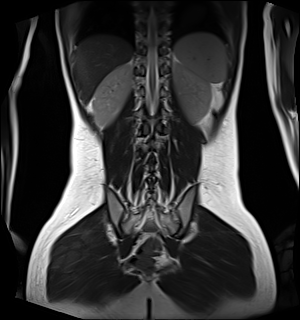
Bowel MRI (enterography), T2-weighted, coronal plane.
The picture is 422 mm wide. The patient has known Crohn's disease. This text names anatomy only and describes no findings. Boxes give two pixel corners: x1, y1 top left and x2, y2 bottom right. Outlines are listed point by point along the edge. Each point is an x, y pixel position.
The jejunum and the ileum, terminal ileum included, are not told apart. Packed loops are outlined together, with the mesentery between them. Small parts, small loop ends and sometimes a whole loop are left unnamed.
The slice passes through the rectum.
The rectum occupies outline 148,237 154,237 161,242 163,245 163,254 153,258 155,260 155,268 151,270 150,273 147,275 141,269 129,263 127,259 136,252 137,248.